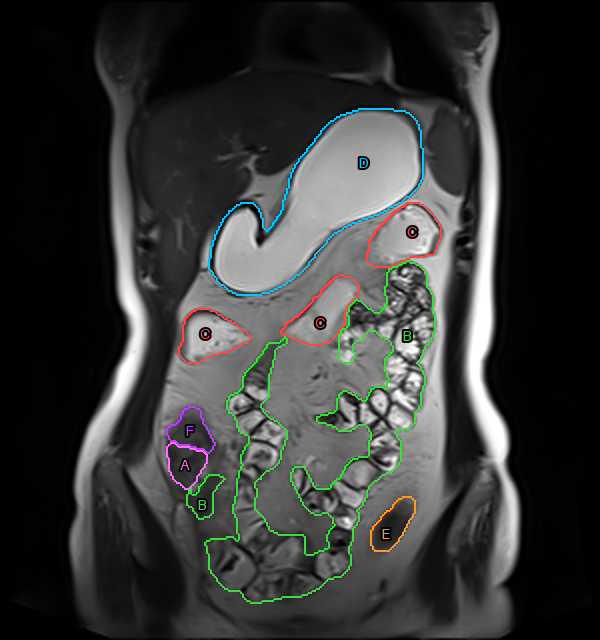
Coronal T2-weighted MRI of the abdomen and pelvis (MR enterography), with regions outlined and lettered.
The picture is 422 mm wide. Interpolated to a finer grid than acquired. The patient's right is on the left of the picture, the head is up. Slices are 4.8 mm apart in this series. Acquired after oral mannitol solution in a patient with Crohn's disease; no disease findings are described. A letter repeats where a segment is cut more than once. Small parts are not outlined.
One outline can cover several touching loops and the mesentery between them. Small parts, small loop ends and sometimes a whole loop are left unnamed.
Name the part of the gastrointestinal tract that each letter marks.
A: cecum
B: small intestine
C: transverse colon
D: stomach
E: sigmoid colon
F: ascending colon